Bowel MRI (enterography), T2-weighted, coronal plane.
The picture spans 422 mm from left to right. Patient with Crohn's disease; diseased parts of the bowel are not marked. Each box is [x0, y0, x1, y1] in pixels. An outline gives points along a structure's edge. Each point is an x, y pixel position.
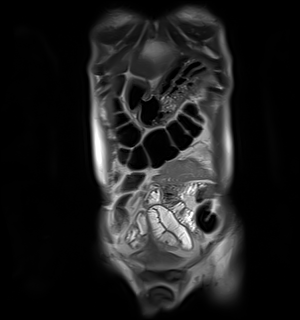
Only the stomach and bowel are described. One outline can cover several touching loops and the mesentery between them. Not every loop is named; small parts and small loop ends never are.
The slice passes through the stomach on both sides of the midline, the small intestine on both sides of the midline, the transverse colon on both sides of the midline and the sigmoid colon on the patient's left.
Gastrointestinal tract on this slice:
- Stomach: outline 183,55 189,55 203,61 209,69 207,78 200,88 182,104 175,117 169,120 166,124 155,128 146,128 142,126 137,118 137,114 131,111 126,103 125,84 127,80 132,77 142,78 149,82 151,91 153,92 157,89 161,79 169,70 174,60
- Small intestine: box [110, 159, 217, 250]; box [115, 172, 144, 192]
- Transverse colon: outline 121,73 125,77 119,98 122,110 129,116 132,122 138,126 142,132 143,137 151,129 164,127 168,122 174,120 177,115 182,111 182,106 186,102 194,102 198,107 199,113 202,118 202,121 200,123 202,128 201,131 198,135 193,137 191,145 181,154 173,159 169,159 167,162 158,168 147,167 140,170 132,170 125,164 122,164 118,159 117,153 121,145 116,140 112,122 108,114 107,102 112,94 112,83 115,77
- Sigmoid colon: box [195, 200, 219, 234]; outline 200,189 203,190 203,193 201,195 201,201 197,202 196,201 196,195